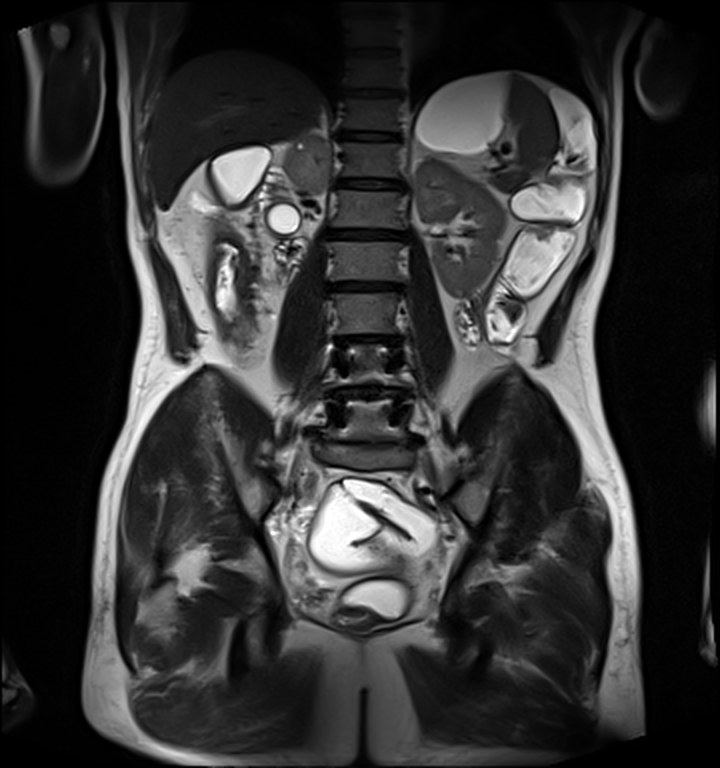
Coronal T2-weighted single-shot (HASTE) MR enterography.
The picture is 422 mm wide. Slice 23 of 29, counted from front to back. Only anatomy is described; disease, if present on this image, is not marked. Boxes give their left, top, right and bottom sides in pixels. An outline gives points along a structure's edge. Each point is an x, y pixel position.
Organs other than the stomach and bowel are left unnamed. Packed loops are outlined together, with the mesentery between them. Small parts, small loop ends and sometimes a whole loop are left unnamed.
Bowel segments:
- Stomach: box left=412, top=70, right=509, bottom=155
- Duodenum: box left=256, top=162, right=291, bottom=215; box left=272, top=234, right=305, bottom=287
- Jejunum/ileum: box left=454, top=298, right=481, bottom=349
- Ascending colon: box left=204, top=144, right=273, bottom=337
- Transverse colon: box left=188, top=192, right=217, bottom=217
- Descending colon: outline (554, 86) (565, 86) (581, 98) (593, 116) (597, 173) (583, 180) (587, 209) (575, 226) (577, 241) (569, 257) (547, 287) (525, 304) (513, 349) (498, 353) (482, 333) (482, 296) (508, 242) (522, 225) (510, 215) (508, 198) (520, 186) (543, 180) (560, 149) (558, 124) (548, 101) (548, 92)
- Sigmoid colon: outline (344, 476) (381, 480) (427, 512) (437, 524) (433, 547) (419, 557) (400, 559) (380, 543) (376, 532) (382, 520) (373, 509) (353, 499) (324, 499) (320, 503) (326, 486)
- Rectum: box left=308, top=500, right=413, bottom=629